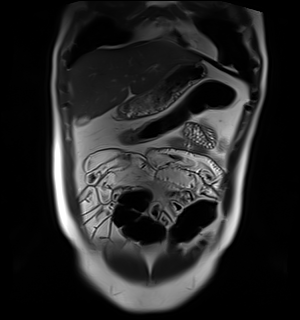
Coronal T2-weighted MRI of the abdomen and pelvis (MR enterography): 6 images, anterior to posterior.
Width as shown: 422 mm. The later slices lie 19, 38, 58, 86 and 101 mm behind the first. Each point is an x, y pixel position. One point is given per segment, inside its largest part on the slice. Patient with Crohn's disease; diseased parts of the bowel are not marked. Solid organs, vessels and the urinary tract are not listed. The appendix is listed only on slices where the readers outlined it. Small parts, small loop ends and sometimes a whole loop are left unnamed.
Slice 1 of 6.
Stomach (169, 89), small intestine (85, 203), transverse colon (211, 94), sigmoid colon (127, 216).
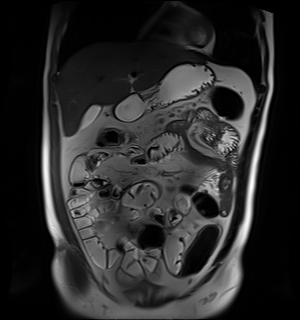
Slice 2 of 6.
Stomach (185, 81), small intestine (225, 138), transverse colon (111, 137), descending colon (235, 112), sigmoid colon (179, 263).
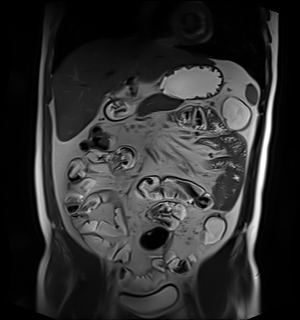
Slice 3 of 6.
Stomach (194, 82), small intestine (92, 183), ascending colon (86, 144), transverse colon (96, 131), descending colon (237, 115), sigmoid colon (151, 187).
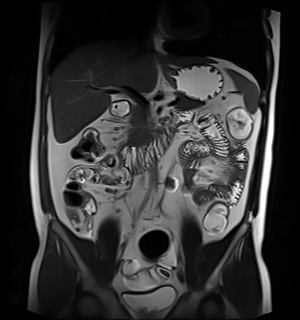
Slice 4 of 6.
Stomach (202, 82), duodenum (137, 159), small intestine (236, 190), cecum (73, 196), ascending colon (89, 151), transverse colon (90, 133), descending colon (239, 123), sigmoid colon (153, 245).
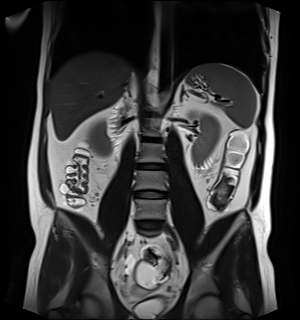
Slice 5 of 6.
Stomach (198, 85), duodenum (116, 135), cecum (75, 202), ascending colon (77, 172), descending colon (237, 145), sigmoid colon (159, 256), rectum (147, 276).
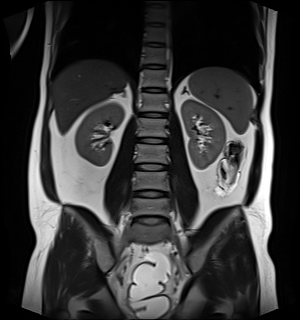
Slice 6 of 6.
Descending colon (229, 170), sigmoid colon (159, 260), rectum (145, 296).
Summary: stomach on slices 1, 2, 3, 4 and 5; duodenum on slices 4 and 5; small intestine on slices 1, 2, 3 and 4; cecum on slices 4 and 5; ascending colon on slices 3, 4 and 5; transverse colon on slices 1, 2, 3 and 4; descending colon on slices 2, 3, 4, 5 and 6; sigmoid colon on slices 1, 2, 3, 4, 5 and 6; rectum on slices 5 and 6.